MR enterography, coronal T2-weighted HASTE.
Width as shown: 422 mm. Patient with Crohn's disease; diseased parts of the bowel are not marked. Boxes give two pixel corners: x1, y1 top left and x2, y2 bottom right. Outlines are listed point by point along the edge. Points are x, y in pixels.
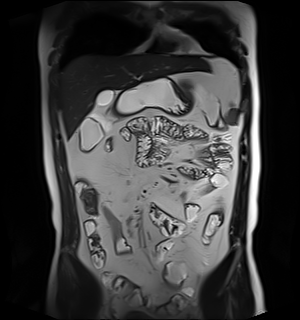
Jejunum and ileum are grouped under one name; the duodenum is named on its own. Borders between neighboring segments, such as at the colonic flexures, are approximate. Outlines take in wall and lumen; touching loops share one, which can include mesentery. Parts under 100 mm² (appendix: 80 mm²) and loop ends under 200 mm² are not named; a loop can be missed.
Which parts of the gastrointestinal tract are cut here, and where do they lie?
The slice passes through the stomach on both sides, the small bowel on both sides, the cecum on the right side, the ascending colon on the right side, the transverse colon on both sides, the descending colon on the left side and the sigmoid colon.
The stomach lies at box x1=112 y1=76 x2=194 y2=117.
The small bowel lies in 8 separate regions: outline 87,219 93,219 95,221 96,232 100,237 100,244 106,253 104,265 99,269 94,267 90,258 87,238 83,227 83,222; outline 104,271 110,272 114,277 117,275 122,275 131,282 137,285 140,288 144,297 149,294 150,295 151,306 155,305 157,307 159,307 166,304 171,296 176,293 180,293 181,290 185,287 193,288 194,293 193,296 188,300 186,306 177,314 158,316 151,313 146,308 130,305 127,303 123,299 123,297 125,297 128,294 126,290 114,292 110,288 104,285 101,281 101,274; outline 103,205 105,205 109,209 110,212 120,222 121,232 126,239 127,243 132,248 131,253 125,253 119,255 115,253 113,233 107,219 102,212; box x1=104 y1=137 x2=112 y2=152; outline 156,115 165,116 182,126 191,124 206,132 208,134 208,140 197,138 182,141 173,140 168,144 171,152 161,164 139,167 135,162 135,136 132,135 130,140 126,141 120,135 119,130 134,117 151,117; outline 151,202 154,202 162,210 186,224 182,234 173,238 172,247 164,255 163,259 159,263 157,262 155,245 163,240 165,237 153,224 149,217 149,205; outline 224,134 229,134 231,136 229,143 232,148 230,154 233,160 233,164 231,169 224,173 228,179 228,184 221,188 215,188 206,194 199,194 199,191 209,184 208,178 190,179 178,171 178,167 185,166 203,169 206,164 201,159 203,153 212,142 214,136; outline 184,191 187,193 186,203 195,203 200,207 200,210 198,212 196,218 190,222 188,222 185,218 184,204 179,196.
The cecum is seen at box x1=85 y1=207 x2=99 y2=218.
Ascending colon, 2 separate parts: box x1=74 y1=176 x2=99 y2=209; box x1=78 y1=118 x2=104 y2=152.
The transverse colon lies in 2 separate regions: outline 92,114 98,114 107,121 112,121 112,126 105,133 105,135 104,130 95,120 90,117 85,118; outline 196,83 198,83 213,95 217,96 219,98 219,101 210,105 208,108 204,108 202,110 199,106 199,101 197,97 189,90 196,87.
The descending colon appears in 2 parts: outline 219,102 220,102 221,115 227,124 227,129 224,131 209,126 204,117 204,113 202,111 204,109 208,109 210,106; box x1=206 y1=197 x2=224 y2=224.
The sigmoid colon appears in 2 parts: box x1=162 y1=261 x2=188 y2=289; outline 205,222 208,225 222,224 212,236 211,241 208,245 204,245 201,242 201,235.